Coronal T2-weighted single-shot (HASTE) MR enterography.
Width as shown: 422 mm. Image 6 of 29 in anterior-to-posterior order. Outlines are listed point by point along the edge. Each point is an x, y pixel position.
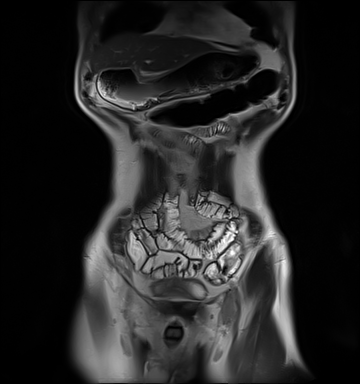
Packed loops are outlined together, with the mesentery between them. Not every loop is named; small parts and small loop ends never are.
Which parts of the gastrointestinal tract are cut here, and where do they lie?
The slice passes through the stomach on both sides of the midline, the small bowel on both sides of the midline, the transverse colon on both sides of the midline and the sigmoid colon to the left of the midline.
The stomach occupies outline 214,48 235,51 253,50 258,54 260,63 256,69 242,79 218,86 204,94 170,99 140,111 121,108 103,100 97,92 95,82 99,72 104,68 125,66 139,71 143,76 155,76 199,53.
The small bowel lies at outline 217,121 226,122 230,126 230,130 225,134 203,137 202,139 210,147 210,153 215,162 217,162 223,155 226,155 228,158 227,176 234,201 242,216 242,222 238,228 236,239 215,260 210,262 209,260 205,260 198,273 192,278 185,279 173,276 161,280 154,280 148,275 135,270 126,254 118,256 113,251 109,246 107,233 119,220 130,218 138,208 144,206 167,187 177,191 182,185 182,181 176,177 178,173 183,173 187,176 185,184 190,190 195,190 208,177 202,172 200,159 197,156 176,146 168,148 155,134 151,132 151,130 159,128 178,133 196,134 200,129 208,127, excluding the area inside outline 182,190 186,192 186,203 189,206 192,207 200,216 212,220 212,223 206,228 193,230 189,234 181,227 179,202 180,192 and outline 211,192 214,192 224,198 226,202 220,203 210,200 209,196.
Transverse colon: outline 266,68 272,69 278,74 279,82 277,89 260,103 253,104 242,111 229,113 207,125 193,127 157,124 148,119 148,115 157,108 180,100 204,97 217,89 243,82 256,72.
The sigmoid colon occupies outline 236,241 242,244 242,266 222,284 213,285 204,276 205,268 209,263 215,261.